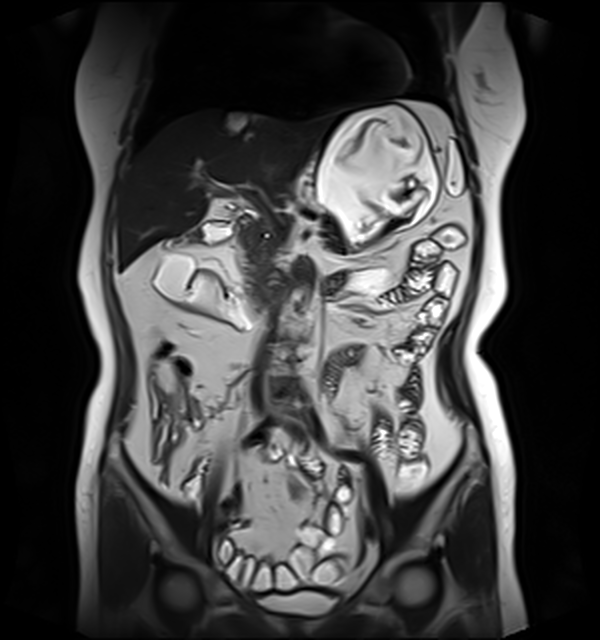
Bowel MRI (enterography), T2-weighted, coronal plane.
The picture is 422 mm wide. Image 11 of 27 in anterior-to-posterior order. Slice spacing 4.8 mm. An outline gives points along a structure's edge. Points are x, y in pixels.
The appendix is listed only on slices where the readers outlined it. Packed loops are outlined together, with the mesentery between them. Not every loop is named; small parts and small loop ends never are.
Seen on this image: the stomach, the duodenum on both sides of the midline, the small bowel on both sides of the midline, the cecum on the patient's right, the ascending colon on the patient's right, the transverse colon on both sides of the midline, the descending colon on the patient's left and the sigmoid colon.
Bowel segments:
- Stomach: outline 388,102 407,106 425,126 435,159 441,164 439,199 431,215 407,231 386,235 363,249 354,249 344,239 338,222 314,199 312,174 326,136 346,114
- Duodenum: outline 240,212 242,214 247,214 249,212 252,216 255,216 255,219 249,225 246,225 241,229 234,223 234,220 238,217; outline 300,254 307,254 317,266 315,287 302,285 290,277 292,262; outline 340,270 347,272 347,281 333,295 324,295 322,282
- Small bowel: outline 198,456 207,456 209,465 197,499 190,499 180,491 180,484; outline 186,392 191,394 192,400 201,404 201,419 207,420 201,431 190,431; outline 272,442 296,456 319,456 325,462 323,483 328,494 338,485 338,468 345,466 349,470 353,497 347,504 343,531 335,538 333,549 313,568 315,583 304,581 289,591 252,591 230,583 216,557 222,526 228,522 247,520 249,525 241,529 230,529 227,539 235,542 246,554 253,554 256,558 269,556 274,562 281,562 288,557 290,548 296,543 296,528 312,511 314,497 308,480 299,469 288,467 283,459 275,463 264,461 262,452; outline 352,342 365,344 365,355 357,367 346,367 343,370 335,397 322,403 318,395 322,364 332,350; outline 426,236 443,250 441,257 444,260 457,266 459,277 445,321 429,351 421,358 425,399 419,415 425,418 427,434 423,455 419,459 399,461 380,459 370,451 372,406 387,410 394,428 399,428 406,419 394,399 394,390 406,379 408,368 390,355 390,348 408,337 414,327 416,312 430,294 424,293 413,301 398,303 385,313 372,311 376,307 374,300 402,279 410,244
- Cecum: outline 154,358 153,385 161,388 167,396 178,384 183,384 189,420 189,431 183,436 183,443 159,467 150,461 152,422 146,387 146,366
- Ascending colon: outline 160,340 173,342 175,344 173,353 179,354 191,362 191,381 187,385 184,385 172,373 170,369 172,362 169,357 156,355 152,359 152,354; outline 194,228 199,228 199,241 190,241 183,245 174,245 171,249 164,249 162,247 162,242 164,240 169,240 172,236 189,232
- Transverse colon: outline 172,248 191,254 198,268 213,270 226,286 233,288 234,294 245,298 245,313 253,320 253,327 247,333 238,333 225,323 180,309 152,287 152,276 162,256; outline 204,220 231,220 233,237 223,243 204,245 200,241 200,224; outline 372,266 385,266 395,276 397,283 375,299 346,291 346,282 352,270
- Descending colon: outline 444,224 457,224 465,232 467,243 457,249 442,249 432,241 430,234; outline 450,136 457,140 465,162 465,191 457,197 450,197 444,189 444,166 448,155 446,140
- Sigmoid colon: outline 328,554 347,554 352,560 359,560 359,565 348,571 339,585 320,585 314,581 314,568; outline 424,454 429,458 429,475 415,485 400,481 396,475 398,462 419,460